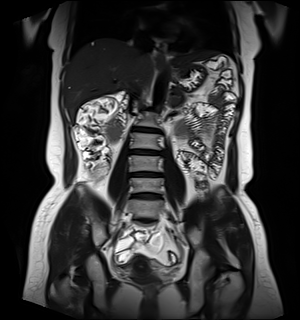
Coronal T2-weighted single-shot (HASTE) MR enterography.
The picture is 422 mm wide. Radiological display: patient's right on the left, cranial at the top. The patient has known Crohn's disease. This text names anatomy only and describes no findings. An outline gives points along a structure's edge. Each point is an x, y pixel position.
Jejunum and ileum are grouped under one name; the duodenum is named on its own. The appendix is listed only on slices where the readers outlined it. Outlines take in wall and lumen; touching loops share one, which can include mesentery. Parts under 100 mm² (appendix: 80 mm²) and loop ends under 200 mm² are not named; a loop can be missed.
The slice passes through the stomach on the left side, the duodenum on the right side, the small intestine on both sides, the cecum on the right side, the ascending colon on the right side, the transverse colon on the left side, the descending colon on the left side and the sigmoid colon on the left side.
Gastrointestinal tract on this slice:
- Stomach: outline (186, 64) (199, 64) (204, 67) (207, 72) (207, 75) (202, 84) (190, 92) (185, 91) (175, 80) (175, 71)
- Duodenum: outline (126, 95) (128, 97) (125, 109) (127, 112) (127, 123) (125, 126) (125, 130) (122, 131) (120, 126) (117, 123) (115, 115) (119, 106) (126, 97)
- Small intestine: outline (131, 224) (144, 227) (153, 233) (159, 232) (163, 239) (163, 244) (158, 252) (147, 245) (142, 245) (132, 251) (132, 255) (126, 262) (120, 263) (114, 256) (114, 245) (122, 231); outline (218, 85) (222, 85) (224, 87) (221, 92) (221, 97) (233, 104) (237, 102) (237, 107) (226, 132) (223, 148) (224, 153) (217, 172) (217, 176) (215, 179) (212, 179) (196, 170) (191, 170) (185, 173) (177, 163) (176, 155) (178, 150) (180, 149) (199, 155) (187, 143) (189, 141) (189, 127) (185, 123) (182, 123) (181, 109) (186, 103) (206, 103) (208, 93), minus the area inside outline (213, 125) (215, 125) (216, 130) (212, 136) (212, 141) (210, 143) (210, 148) (205, 144) (203, 135) (204, 130) (207, 127) (210, 127)
- Cecum: outline (104, 154) (107, 154) (109, 157) (111, 157) (111, 162) (105, 177) (99, 177) (91, 173) (84, 163) (88, 160) (96, 159)
- Ascending colon: outline (112, 96) (116, 98) (118, 108) (100, 126) (100, 132) (107, 140) (107, 143) (112, 151) (112, 155) (109, 156) (107, 153) (104, 153) (96, 158) (88, 159) (84, 162) (81, 151) (76, 144) (73, 134) (77, 110) (86, 102) (101, 97)
- Transverse colon: outline (221, 55) (225, 56) (228, 59) (228, 67) (226, 69) (221, 68) (218, 70) (212, 70) (207, 66) (202, 64) (203, 61) (214, 59)
- Descending colon: outline (194, 171) (199, 172) (206, 176) (206, 179) (208, 182) (208, 189) (205, 193) (201, 193) (196, 190) (193, 175); outline (228, 68) (231, 69) (232, 71) (233, 85) (231, 88) (238, 98) (238, 100) (234, 103) (222, 97) (222, 92) (225, 88) (222, 84) (216, 84) (214, 86) (214, 81) (220, 76) (220, 73)
- Sigmoid colon: outline (168, 250) (170, 250) (176, 254) (179, 261) (178, 263) (171, 266) (171, 264) (169, 262) (167, 255)